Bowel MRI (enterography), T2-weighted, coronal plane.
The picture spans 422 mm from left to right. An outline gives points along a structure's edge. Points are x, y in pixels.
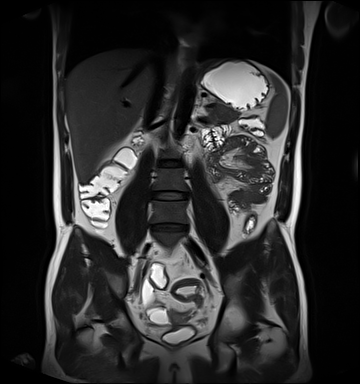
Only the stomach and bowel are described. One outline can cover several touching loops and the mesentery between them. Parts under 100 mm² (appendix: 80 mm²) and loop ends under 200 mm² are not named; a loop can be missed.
The slice passes through the stomach on the patient's left, the duodenum on the patient's right, the small bowel on both sides of the midline, the ascending colon on the patient's right, the transverse colon on the patient's right, the descending colon on the patient's left, the sigmoid colon and the rectum.
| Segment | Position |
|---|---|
| stomach | outline 231,59 251,62 265,75 269,83 269,90 265,98 256,107 244,112 233,109 210,94 199,84 199,80 205,71 223,61 |
| duodenum | outline 136,129 142,131 144,139 144,142 139,151 131,145 132,133 |
| small bowel | outline 145,278 148,278 154,288 156,300 162,303 168,309 173,309 180,313 192,308 195,309 196,303 177,301 171,297 169,290 173,283 181,279 197,278 203,285 203,305 199,309 196,308 195,314 184,322 157,325 150,321 141,303 140,292, not counting the area inside outline 194,286 195,286 195,287 193,290 193,292 192,292 188,295 181,294 177,292 177,290 180,288 183,288 184,287 187,288 188,287 193,287; outline 222,123 230,124 236,133 247,135 259,144 263,145 267,153 267,159 275,171 267,200 264,203 256,204 251,209 237,215 233,215 229,211 227,198 229,193 242,188 245,185 231,176 226,176 215,183 210,181 206,173 206,153 200,142 200,131 202,128, not counting the area inside outline 233,150 236,150 236,152 232,156 232,160 234,162 242,163 246,166 246,167 244,168 233,167 232,165 227,161 225,155 228,152 |
| ascending colon | outline 112,159 127,170 127,173 119,187 108,196 112,210 108,224 106,228 98,231 81,210 78,184 87,183 |
| transverse colon | outline 123,146 133,148 138,157 136,164 130,169 124,168 113,158 118,149 |
| descending colon | outline 250,115 258,115 263,121 264,137 269,144 259,141 255,136 243,130 239,126 238,120; outline 252,211 257,214 256,224 249,234 244,234 242,230 245,218 |
| sigmoid colon | outline 153,262 160,262 165,267 169,278 168,285 165,289 155,288 149,280 150,265 |
| rectum | outline 185,324 192,325 197,330 196,335 177,345 170,345 162,341 161,336 166,331 175,325 |